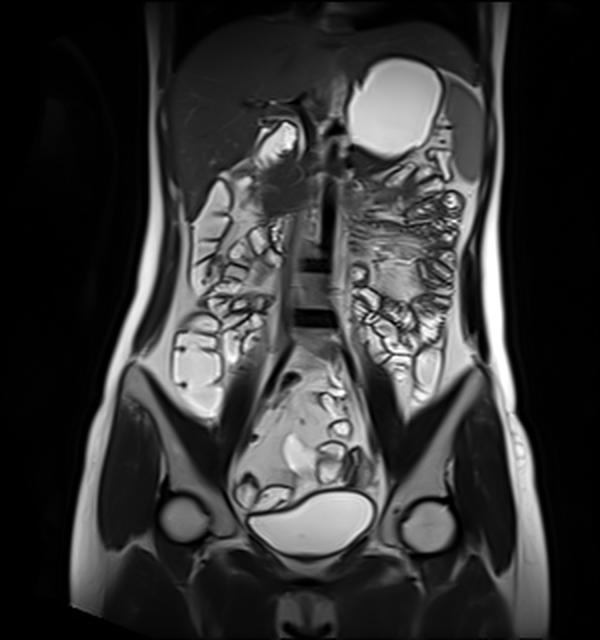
Coronal T2-weighted single-shot (HASTE) MR enterography.
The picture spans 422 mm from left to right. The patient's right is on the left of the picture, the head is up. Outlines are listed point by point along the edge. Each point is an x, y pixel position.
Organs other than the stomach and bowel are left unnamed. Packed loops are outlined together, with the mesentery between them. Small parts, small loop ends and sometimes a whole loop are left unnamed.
The slice passes through the stomach on both sides, the duodenum on both sides, the jejunum/ileum on both sides, the ascending colon on the right side, the transverse colon on the right side, the descending colon on the left side and the sigmoid colon on the left side.
Bowel segments:
- Stomach: outline (248, 164) (253, 164) (257, 170) (257, 181) (251, 195) (240, 193) (232, 185) (232, 172); outline (384, 56) (419, 58) (431, 64) (445, 82) (443, 103) (429, 139) (409, 155) (395, 161) (378, 159) (356, 147) (346, 135) (344, 121) (344, 102) (350, 82) (368, 64)
- Duodenum: outline (280, 120) (291, 120) (297, 124) (297, 145) (279, 161) (263, 171) (258, 171) (252, 163) (256, 146) (262, 136); outline (300, 208) (315, 210) (315, 233) (304, 235) (302, 224) (296, 221) (289, 230) (285, 251) (276, 251) (268, 239) (266, 220); outline (352, 176) (361, 178) (367, 184) (367, 189) (363, 199) (357, 204) (355, 219) (346, 223) (342, 219) (344, 184)
- Jejunum/ileum: outline (258, 224) (265, 226) (267, 241) (281, 256) (281, 265) (268, 269) (259, 259) (253, 262) (241, 293) (267, 294) (271, 296) (271, 305) (265, 310) (263, 335) (257, 345) (230, 365) (220, 351) (222, 324) (201, 301) (198, 303) (198, 296) (205, 294) (214, 278) (218, 277) (228, 248); outline (330, 376) (337, 376) (347, 388) (345, 405) (353, 426) (351, 437) (345, 442) (347, 451) (343, 458) (347, 485) (322, 485) (279, 509) (254, 511) (240, 507) (234, 499) (234, 486) (248, 472) (257, 478) (260, 488) (270, 484) (294, 485) (294, 474) (282, 457) (282, 442) (288, 434) (295, 434) (310, 450) (330, 439) (328, 424) (332, 416) (316, 401) (318, 392) (330, 389); outline (406, 162) (433, 166) (443, 180) (443, 187) (457, 190) (465, 198) (465, 207) (455, 244) (453, 295) (451, 307) (445, 314) (445, 327) (439, 328) (439, 335) (433, 343) (417, 348) (411, 358) (409, 377) (405, 381) (396, 381) (368, 355) (360, 341) (350, 311) (352, 284) (348, 279) (348, 268) (354, 262) (363, 262) (369, 268) (369, 285) (374, 290) (394, 300) (409, 302) (424, 291) (414, 273) (414, 260) (420, 257) (420, 242) (411, 235) (378, 227) (375, 237) (359, 253) (352, 255) (346, 249) (346, 230) (352, 224) (363, 226) (364, 218) (370, 212) (377, 214) (380, 220) (397, 222) (400, 219) (393, 209) (380, 207) (372, 201) (366, 178) (383, 174)
- Ascending colon: outline (200, 302) (221, 324) (219, 353) (225, 364) (221, 380) (223, 401) (213, 419) (194, 413) (170, 377) (172, 336) (180, 320) (197, 310)
- Transverse colon: outline (216, 178) (223, 178) (233, 192) (233, 207) (229, 212) (233, 223) (217, 252) (221, 258) (217, 277) (213, 278) (205, 293) (196, 295) (188, 283) (188, 226)
- Descending colon: outline (442, 326) (445, 328) (443, 367) (439, 373) (422, 375) (414, 369) (414, 356) (420, 346) (433, 344) (438, 339); outline (432, 146) (447, 148) (451, 152) (453, 177) (449, 181) (444, 181) (440, 172) (426, 159) (426, 150)
- Sigmoid colon: outline (354, 446) (361, 446) (363, 453) (373, 464) (371, 477) (359, 487) (348, 485) (344, 465) (348, 450); outline (442, 368) (437, 391) (421, 403) (414, 401) (412, 399) (412, 386) (414, 385) (412, 370) (422, 376) (431, 376) (439, 374)